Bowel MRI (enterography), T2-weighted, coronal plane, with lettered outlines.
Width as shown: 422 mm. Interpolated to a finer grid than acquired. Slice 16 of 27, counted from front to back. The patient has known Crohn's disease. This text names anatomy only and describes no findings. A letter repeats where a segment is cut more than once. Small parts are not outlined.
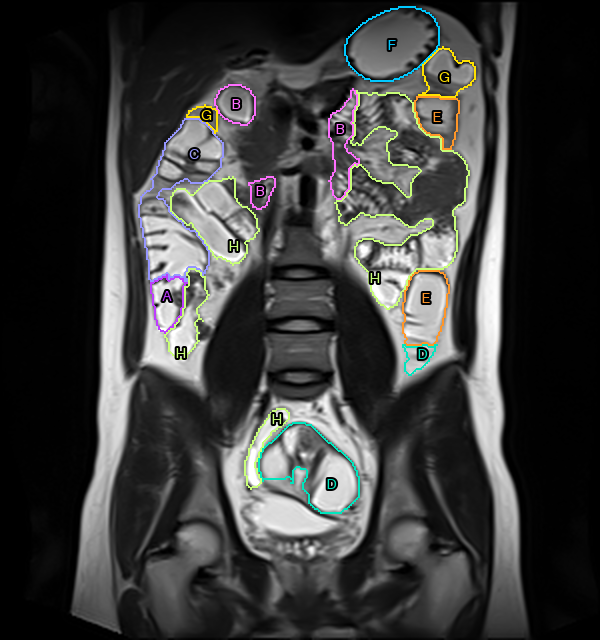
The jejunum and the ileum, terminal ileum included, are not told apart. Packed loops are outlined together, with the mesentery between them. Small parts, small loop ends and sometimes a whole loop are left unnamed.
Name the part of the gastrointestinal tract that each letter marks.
A: cecum
B: duodenum
C: ascending colon
D: sigmoid colon
E: descending colon
F: stomach
G: transverse colon
H: small intestine